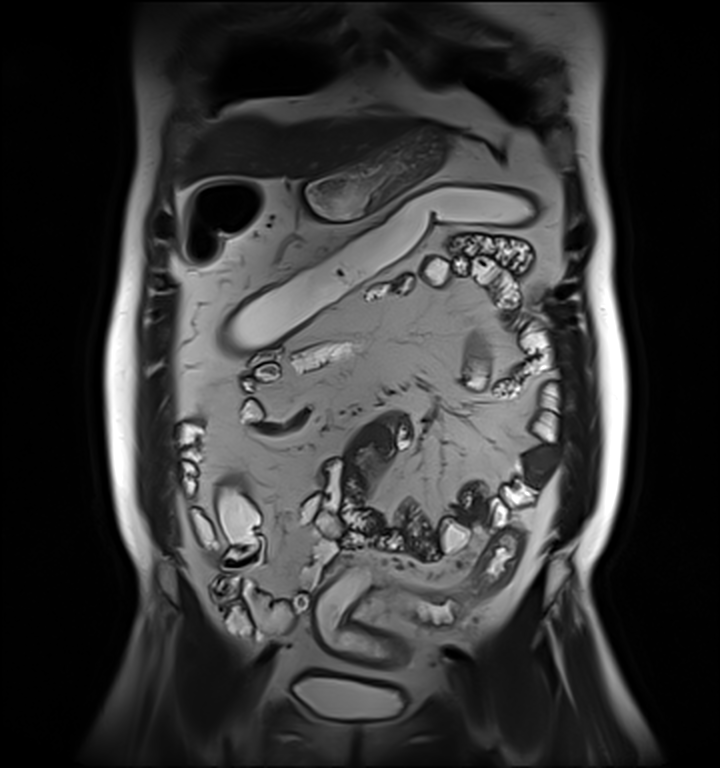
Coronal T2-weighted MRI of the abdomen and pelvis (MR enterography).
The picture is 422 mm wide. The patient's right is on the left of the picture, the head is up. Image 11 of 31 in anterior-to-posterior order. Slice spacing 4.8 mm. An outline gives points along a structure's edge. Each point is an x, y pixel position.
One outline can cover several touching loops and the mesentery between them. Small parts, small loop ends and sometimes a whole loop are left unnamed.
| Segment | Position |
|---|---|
| stomach | outline 430,130 447,136 449,142 447,159 433,175 353,223 320,223 304,213 298,190 306,180 338,166 379,160 392,150 421,142 |
| small bowel | outline 550,376 559,380 563,392 559,455 555,471 535,505 514,511 509,525 497,531 476,527 463,551 435,563 377,549 358,549 334,559 313,596 309,615 302,615 285,637 254,643 224,629 222,616 208,595 208,584 218,570 192,535 186,515 188,500 178,483 174,441 178,420 197,414 207,422 195,503 215,520 214,484 228,474 245,478 247,493 263,514 261,531 267,542 265,563 248,567 245,575 276,598 289,598 300,587 300,570 310,561 318,537 313,527 300,523 298,508 306,496 320,487 316,476 322,462 341,456 364,424 384,412 403,410 413,426 409,447 400,451 373,482 367,503 393,524 398,504 411,496 435,524 450,511 456,492 468,480 483,480 493,492 512,475 518,456 536,443 526,424 536,411 538,386; outline 276,346 283,348 283,373 275,383 260,385 253,395 263,404 267,419 272,422 285,422 304,406 311,408 311,417 297,431 285,435 262,435 244,427 238,419 240,404 246,397 238,385 238,376 248,367 252,356; outline 318,342 351,342 357,349 347,359 309,373 296,373 288,363 290,352; outline 454,232 509,234 525,238 535,248 537,259 521,280 521,291 526,300 532,294 541,296 541,317 551,334 555,369 526,381 515,399 502,401 489,389 472,393 458,383 464,348 472,336 477,336 491,354 492,382 524,359 516,338 502,327 486,290 469,277 454,277 441,289 418,279 407,295 364,299 366,288 372,284 391,280 402,272 417,272 424,256 445,256 444,240 |
| transverse colon | outline 226,178 259,184 265,194 263,211 247,231 225,242 213,263 205,267 190,265 180,255 184,204 196,186; outline 436,182 519,186 539,198 543,211 533,225 521,229 436,225 405,259 324,309 279,345 249,357 230,357 218,347 216,334 222,320 244,296 321,262 350,236 383,218 406,196 |
| sigmoid colon | outline 506,526 519,526 529,534 511,581 470,609 455,627 428,629 367,591 347,612 354,624 401,636 411,648 407,665 399,669 370,669 338,659 316,643 310,623 314,596 342,570 369,564 422,588 449,588 468,579 490,536 |